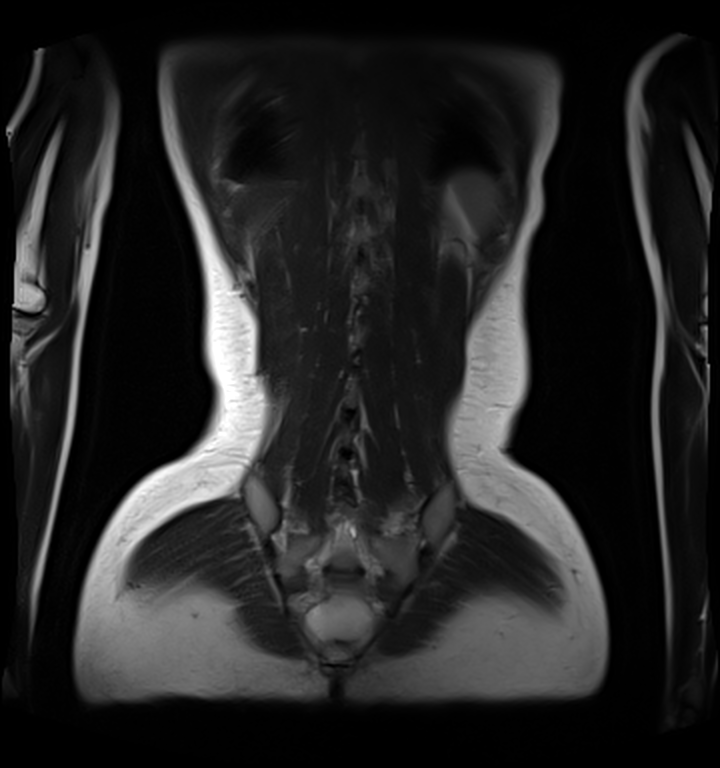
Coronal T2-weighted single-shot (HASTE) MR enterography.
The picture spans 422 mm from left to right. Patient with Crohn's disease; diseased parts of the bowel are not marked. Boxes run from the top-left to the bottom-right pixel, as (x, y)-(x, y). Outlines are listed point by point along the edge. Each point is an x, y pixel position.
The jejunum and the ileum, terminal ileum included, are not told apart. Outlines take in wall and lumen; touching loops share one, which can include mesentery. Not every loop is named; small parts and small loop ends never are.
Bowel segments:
- Rectum: box (298, 594)-(381, 659)